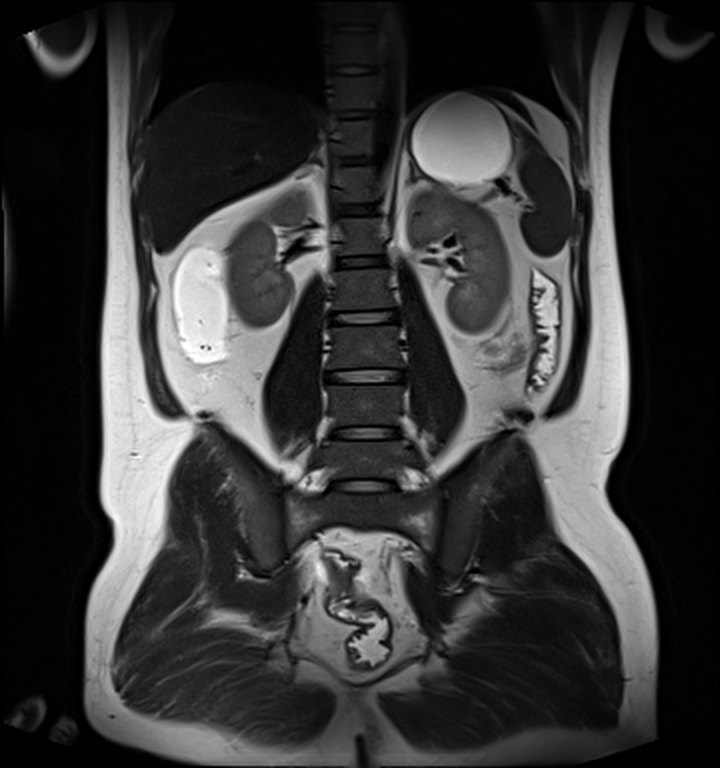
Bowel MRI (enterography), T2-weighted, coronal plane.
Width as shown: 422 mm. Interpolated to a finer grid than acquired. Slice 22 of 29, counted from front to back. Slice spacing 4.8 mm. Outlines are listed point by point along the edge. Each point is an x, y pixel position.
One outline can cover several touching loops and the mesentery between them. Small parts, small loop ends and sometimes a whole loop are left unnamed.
The slice passes through the stomach on the patient's left, the small intestine (jejunum and ileum) on the patient's left, the ascending colon on the patient's right, the descending colon on the patient's left, the sigmoid colon and the rectum.
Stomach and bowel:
- Stomach: outline 452,90 481,94 493,100 507,116 513,132 513,157 507,169 493,181 461,189 450,187 422,175 410,159 408,132 412,122 430,102
- Small intestine (jejunum and ileum): outline 518,340 525,342 523,357 503,373 488,373 486,364 492,360 505,360 516,349
- Ascending colon: outline 198,242 227,256 231,298 227,357 211,371 186,359 172,317 172,272 184,250
- Descending colon: outline 532,268 543,270 561,290 561,339 555,373 541,393 526,397 524,384 532,355 532,332 528,321
- Sigmoid colon: outline 330,548 357,558 361,564 351,576 355,590 353,599 324,599 324,586 331,584 336,575 322,561 322,554
- Rectum: outline 356,596 360,600 377,600 393,622 391,657 371,671 352,669 346,659 344,642 356,626 330,617 324,609 324,600 345,602